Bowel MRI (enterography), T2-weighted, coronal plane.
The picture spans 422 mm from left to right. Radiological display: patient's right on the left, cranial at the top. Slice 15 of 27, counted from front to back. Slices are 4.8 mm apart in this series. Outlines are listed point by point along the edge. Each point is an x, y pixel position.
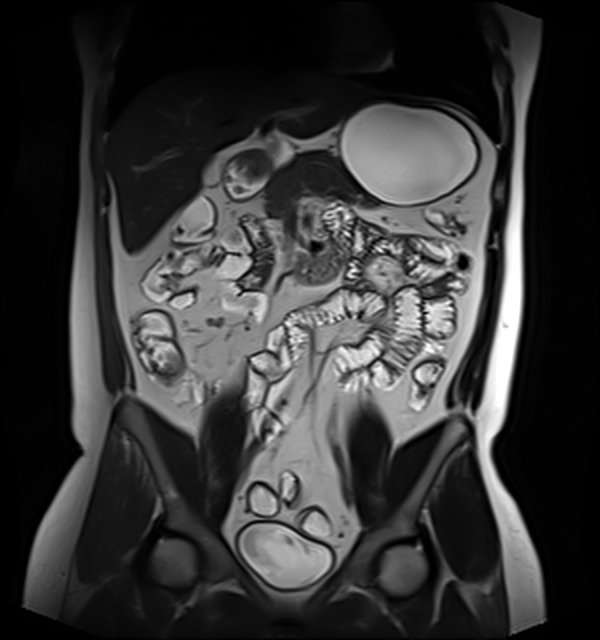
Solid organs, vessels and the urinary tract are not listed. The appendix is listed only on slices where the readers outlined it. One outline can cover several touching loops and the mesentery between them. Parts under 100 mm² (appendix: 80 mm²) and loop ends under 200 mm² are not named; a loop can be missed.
Stomach, 2 separate parts: outline 282,142 295,144 297,153 285,165 278,167 269,176 267,183 265,179 246,175 237,165 226,159 240,150 271,150; outline 376,100 429,104 461,118 473,130 481,148 481,161 475,175 451,195 429,205 396,207 368,195 350,177 340,159 338,134 350,114.
Duodenum, 2 separate parts: outline 228,162 237,166 246,176 265,180 261,193 243,203 232,201 222,189 222,170; outline 338,202 351,208 357,216 349,255 333,279 325,283 300,283 296,268 292,265 292,256 299,252 310,260 317,260 324,253 330,245 330,238 320,214 328,206.
The jejunum/ileum lies in 3 separate regions: outline 244,214 255,216 263,224 275,250 273,273 265,286 269,309 261,323 256,323 243,311 222,309 220,282 211,267 198,269 179,280 180,288 194,284 199,288 197,301 187,309 178,311 165,303 154,303 142,293 140,280 160,256 172,250 191,250 208,242 217,244 222,236 236,227 238,218; outline 184,370 193,372 202,382 208,384 221,380 221,391 210,395 201,405 194,405 191,401 176,403 172,398 180,392 174,391 170,386; outline 358,218 377,224 392,234 433,236 455,246 457,255 453,265 458,272 465,274 467,280 465,291 455,298 457,329 445,340 441,353 418,353 407,364 399,385 393,391 344,393 338,387 328,354 340,344 359,342 378,320 344,319 339,323 314,327 307,351 287,374 287,383 275,410 285,412 289,423 269,441 254,437 250,429 250,414 242,397 246,358 264,349 266,332 279,324 290,310 315,304 344,285 342,266 350,255, not counting the area inside outline 378,256 389,256 397,260 403,273 415,280 415,283 400,285 391,295 384,295 374,289 364,277 364,268.
The cecum is seen at outline 176,332 183,354 183,371 173,381 164,379 161,383 156,383 146,373 144,362 140,359 140,350 152,338 175,338.
Ascending colon, 2 separate parts: outline 140,310 167,310 175,322 175,337 156,335 141,347 132,347 128,339 128,328 134,321 132,318; outline 200,230 213,230 215,237 203,245 194,245 191,249 174,249 168,239 170,232 193,234.
The transverse colon appears in 2 parts: outline 198,194 209,196 217,208 215,229 200,229 193,233 172,231 182,208; outline 424,208 437,208 455,216 465,226 465,233 459,237 450,237 432,227 422,215.
The descending colon lies in 2 separate regions: outline 428,354 439,354 445,360 445,367 441,379 433,388 433,399 429,407 416,411 408,405 410,370; outline 460,252 465,252 471,258 471,267 467,273 458,271 454,265.
The sigmoid colon lies in 2 separate regions: outline 284,470 297,474 301,482 297,505 290,509 282,503 279,513 273,517 258,517 248,513 246,488 254,480 263,480 277,490 278,478; outline 308,506 319,506 329,516 333,526 331,535 316,539 306,535 298,527 296,516.